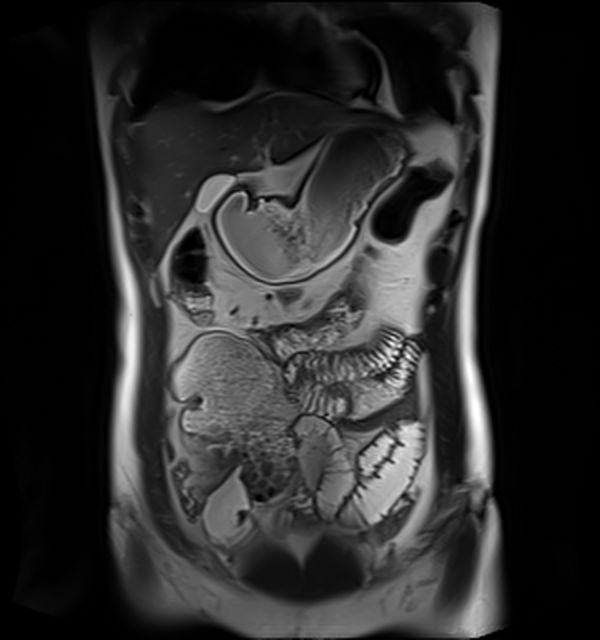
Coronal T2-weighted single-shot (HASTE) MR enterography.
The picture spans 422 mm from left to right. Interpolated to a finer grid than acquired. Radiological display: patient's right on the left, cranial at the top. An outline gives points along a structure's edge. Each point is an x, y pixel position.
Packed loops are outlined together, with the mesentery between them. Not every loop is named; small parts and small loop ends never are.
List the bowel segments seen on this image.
The slice passes through the stomach on both sides of the midline, the small intestine (jejunum and ileum) on both sides of the midline, the transverse colon on both sides of the midline and the sigmoid colon on the patient's left.
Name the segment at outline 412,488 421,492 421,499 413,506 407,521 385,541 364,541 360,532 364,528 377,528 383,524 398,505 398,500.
Sigmoid colon.
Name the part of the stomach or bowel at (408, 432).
Small intestine (jejunum and ileum).
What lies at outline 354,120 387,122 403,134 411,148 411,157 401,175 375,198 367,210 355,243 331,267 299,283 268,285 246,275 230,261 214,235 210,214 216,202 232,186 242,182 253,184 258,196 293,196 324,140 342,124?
Stomach.
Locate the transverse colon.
Outline 190,226 199,226 207,242 207,283 213,288 213,321 209,325 194,323 184,306 170,293 170,252; outline 368,244 379,248 381,259 369,266 363,278 363,287 369,296 365,321 349,333 338,335 317,353 294,353 283,361 276,361 269,353 264,353 248,337 248,328 263,330 266,326 295,322 317,312 326,296 339,290 340,284 348,277 350,258; outline 432,158 443,158 451,166 453,179 447,189 417,210 411,233 403,243 386,245 376,241 368,227 376,204 404,177 410,166 427,164.